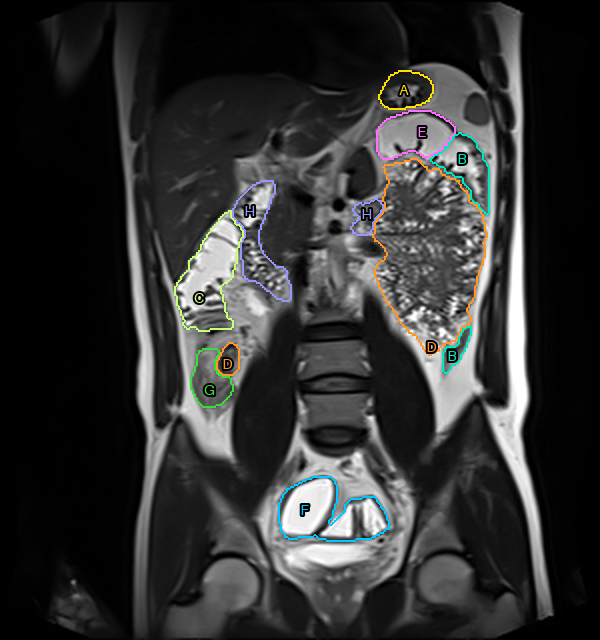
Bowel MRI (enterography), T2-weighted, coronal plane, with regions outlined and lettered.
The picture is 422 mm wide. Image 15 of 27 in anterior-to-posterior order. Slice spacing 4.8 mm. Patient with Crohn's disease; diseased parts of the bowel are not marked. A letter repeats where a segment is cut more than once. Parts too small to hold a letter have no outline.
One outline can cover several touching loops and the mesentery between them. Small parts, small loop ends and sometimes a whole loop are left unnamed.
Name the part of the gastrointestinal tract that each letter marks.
A: stomach
B: descending colon
C: ascending colon
D: jejunum/ileum
E: transverse colon
F: sigmoid colon
G: cecum
H: duodenum